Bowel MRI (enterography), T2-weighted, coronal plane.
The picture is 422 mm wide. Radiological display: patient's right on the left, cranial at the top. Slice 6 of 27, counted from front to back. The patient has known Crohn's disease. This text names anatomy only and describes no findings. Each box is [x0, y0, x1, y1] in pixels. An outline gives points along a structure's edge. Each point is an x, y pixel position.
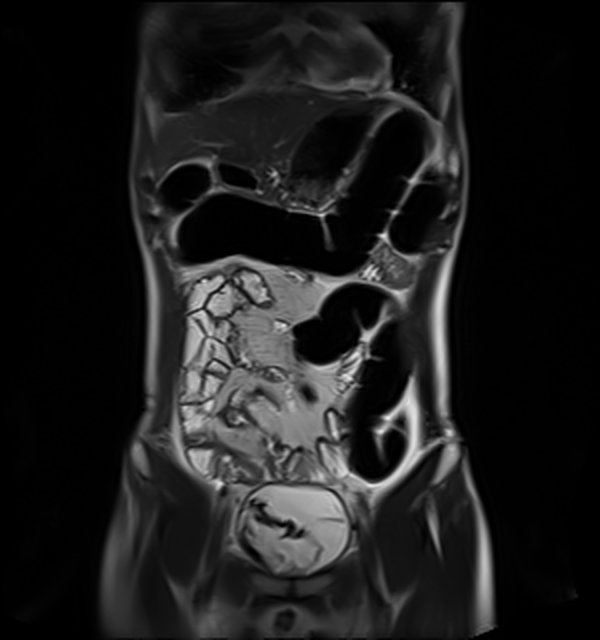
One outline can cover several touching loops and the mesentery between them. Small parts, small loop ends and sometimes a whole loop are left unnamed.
This slice shows the stomach on both sides, the small intestine (jejunum and ileum) on both sides, the transverse colon on both sides, the descending colon on the left side and the sigmoid colon.
{"stomach": "outline 372,98 397,100 403,105 394,107 379,122 373,141 351,176 345,193 329,211 312,213 288,209 273,199 236,193 224,187 216,177 214,162 220,156 254,166 281,166 288,161 308,128 336,102", "small intestine (jejunum and ileum)": "outline 230,264 257,270 271,290 275,301 269,309 252,305 245,311 236,311 231,321 239,328 247,353 264,366 283,368 287,379 272,383 241,367 232,369 215,396 218,408 226,403 232,390 239,388 249,392 259,386 279,404 279,409 272,411 265,405 254,405 251,415 255,418 255,425 245,429 226,427 219,419 214,419 211,427 226,446 243,452 254,464 261,466 266,457 264,436 273,434 290,446 311,448 314,440 326,433 324,410 335,406 341,412 339,441 345,448 347,477 327,485 270,481 257,485 232,483 214,487 186,461 178,421 178,390 182,383 180,368 186,333 180,284 214,270 225,270; outline 290,268 292,270 299,270 300,272 309,272 313,276 313,279 302,283 301,281 294,279 288,273; outline 358,340 368,346 371,344 369,357 361,362 353,387 343,395 336,395 334,376 340,367 340,360; outline 380,242 389,244 398,256 413,266 413,281 409,287 392,289 383,283 364,281 360,277 360,270 368,263 374,248", "transverse colon": "outline 400,106 415,108 427,118 435,145 423,162 425,167 417,172 403,194 399,209 389,224 387,237 384,235 375,244 367,263 357,273 347,277 324,277 307,269 270,265 239,255 222,257 203,265 182,265 176,261 176,226 182,216 168,213 156,197 160,182 176,166 190,162 205,164 213,182 210,192 225,190 294,212 323,216 346,193 364,154 374,141 380,122", "descending colon": "box [380, 412, 409, 475]; outline 428,164 441,170 441,187 449,201 445,213 435,224 429,245 419,253 406,255 392,247 388,230 404,194", "sigmoid colon": "outline 346,282 369,282 393,290 401,307 391,317 405,324 411,346 409,377 401,401 383,416 381,425 375,430 375,443 379,446 383,465 391,474 379,483 368,483 348,469 350,428 342,417 342,406 356,385 358,370 370,357 374,330 362,331 357,343 333,363 310,365 300,363 294,357 296,326 313,318 328,292"}